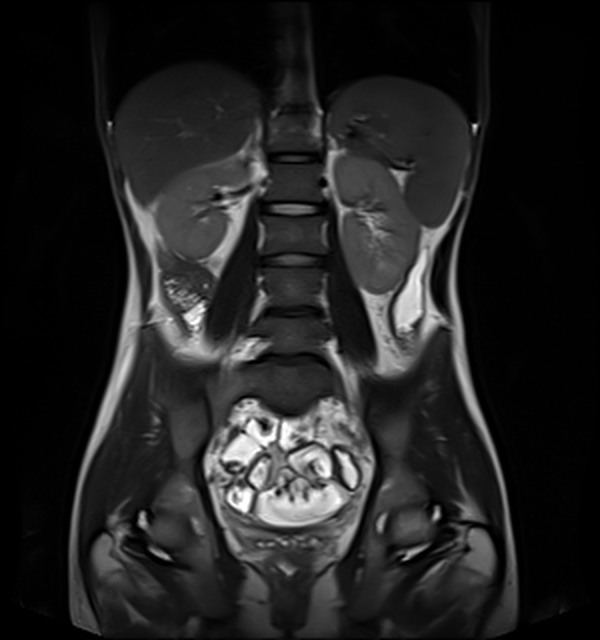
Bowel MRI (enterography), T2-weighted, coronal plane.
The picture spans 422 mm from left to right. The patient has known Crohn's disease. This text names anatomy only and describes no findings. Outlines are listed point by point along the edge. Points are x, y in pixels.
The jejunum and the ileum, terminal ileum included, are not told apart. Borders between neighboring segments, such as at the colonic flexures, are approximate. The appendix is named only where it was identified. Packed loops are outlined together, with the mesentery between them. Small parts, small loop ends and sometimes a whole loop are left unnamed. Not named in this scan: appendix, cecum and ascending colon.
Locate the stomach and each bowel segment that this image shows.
The slice passes through the small intestine (jejunum and ileum) on both sides, the descending colon on the left side, the sigmoid colon on the left side and the rectum.
The small intestine (jejunum and ileum) appears in 2 parts: outline (158, 250) (171, 252) (190, 266) (207, 270) (215, 278) (215, 291) (207, 302) (201, 331) (195, 335) (182, 335) (176, 318) (164, 303) (160, 291) (162, 274) (154, 261); outline (246, 400) (257, 400) (266, 414) (299, 420) (313, 430) (320, 444) (329, 448) (327, 451) (333, 462) (331, 479) (339, 482) (347, 492) (345, 505) (338, 507) (329, 519) (311, 527) (272, 527) (226, 503) (216, 483) (214, 456) (234, 433) (242, 415) (240, 408), minus the area inside outline (274, 444) (285, 456) (285, 465) (275, 473) (272, 471) (272, 456) (268, 453) (268, 448).
Descending colon: outline (420, 248) (427, 248) (429, 252) (425, 270) (425, 317) (413, 347) (402, 351) (390, 335) (386, 310).
The sigmoid colon is seen at outline (332, 446) (343, 446) (361, 464) (361, 491) (346, 489) (338, 481) (338, 468) (330, 453).
The rectum lies at outline (276, 556) (291, 558) (305, 570) (303, 575) (293, 581) (284, 581) (272, 571) (272, 560).